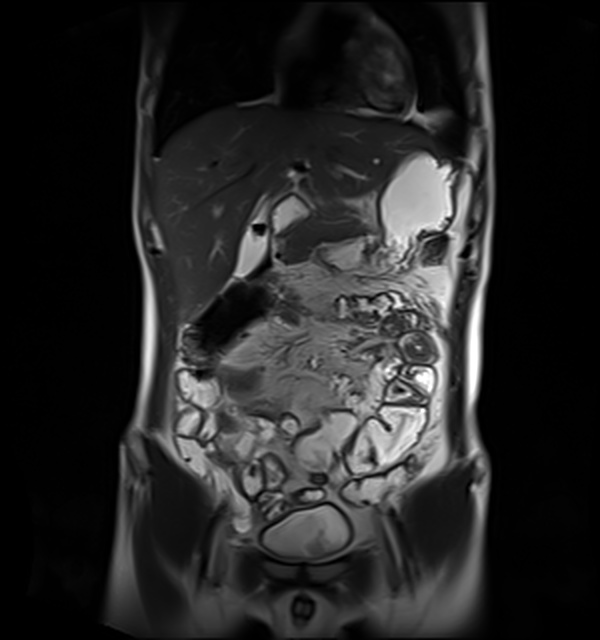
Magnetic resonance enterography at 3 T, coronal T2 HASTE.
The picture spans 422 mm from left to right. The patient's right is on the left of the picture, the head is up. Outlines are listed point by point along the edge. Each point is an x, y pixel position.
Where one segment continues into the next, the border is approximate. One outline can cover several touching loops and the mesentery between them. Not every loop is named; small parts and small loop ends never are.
The slice passes through the stomach, the duodenum, the small intestine on both sides of the midline, the transverse colon on both sides of the midline, the descending colon to the left of the midline and the sigmoid colon to the left of the midline.
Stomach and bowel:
- Stomach: outline 414,148 427,148 461,164 457,213 451,225 443,233 424,237 409,269 399,277 352,279 337,269 330,269 316,257 316,248 322,242 343,242 366,232 382,231 376,217 378,192 400,156
- Duodenum: outline 290,192 309,204 311,215 300,219 278,239 268,231 268,212 282,194
- Small intestine: outline 236,280 267,284 299,310 301,319 297,325 278,325 272,319 272,307 261,323 256,323 241,341 234,343 221,359 213,363 235,366 248,372 263,368 265,375 253,401 265,400 271,404 291,394 291,413 299,418 302,428 311,428 326,410 342,407 340,396 330,385 332,374 347,374 359,384 368,373 370,362 358,359 358,354 364,348 384,341 382,332 376,328 390,310 411,308 423,314 425,323 437,332 435,341 439,352 433,364 437,385 429,400 429,423 415,449 375,475 356,475 343,487 326,485 325,499 319,505 294,509 277,523 268,523 259,513 254,513 251,527 243,533 232,525 232,500 218,493 207,479 198,477 178,455 172,441 172,424 176,417 174,406 178,397 174,381 178,369 174,351 176,330 184,322 193,322 216,299 218,292, minus the area inside outline 224,386 227,390 227,397 230,400 235,400 236,402 241,402 243,404 239,408 239,413 243,416 241,429 238,427 238,422 231,415 228,415 225,411 214,411 214,406 222,399, outline 220,434 237,434 231,442 231,455 220,447 and outline 280,436 289,442 289,451 305,470 309,482 309,485 287,495 284,493 284,484 288,481 290,472 280,456 268,449
- Transverse colon: outline 264,258 271,260 269,271 277,274 275,285 271,281 269,283 254,283 246,279 246,276 251,274; outline 282,284 287,286 294,294 299,294 301,296 299,301 303,302 306,308 311,308 313,310 313,313 309,317 302,315 300,310 296,309 286,299 286,296 283,293 280,293; outline 382,290 397,290 400,294 410,296 433,296 439,306 439,317 435,321 441,324 449,339 434,331 426,323 426,316 411,307 390,309 377,327 368,327 351,317 334,319 330,315 332,304 338,296 375,296
- Descending colon: outline 438,234 445,234 449,238 445,259 441,263 426,267 420,259 420,252 426,242
- Sigmoid colon: outline 408,454 415,454 423,462 423,467 413,479 396,487 381,503 352,507 338,497 338,488 343,488 352,478 375,476 395,466